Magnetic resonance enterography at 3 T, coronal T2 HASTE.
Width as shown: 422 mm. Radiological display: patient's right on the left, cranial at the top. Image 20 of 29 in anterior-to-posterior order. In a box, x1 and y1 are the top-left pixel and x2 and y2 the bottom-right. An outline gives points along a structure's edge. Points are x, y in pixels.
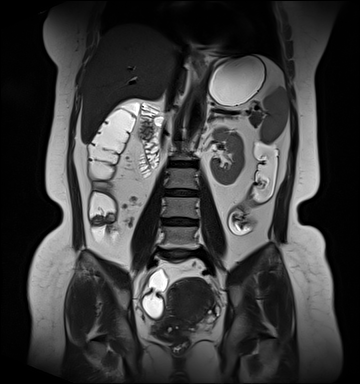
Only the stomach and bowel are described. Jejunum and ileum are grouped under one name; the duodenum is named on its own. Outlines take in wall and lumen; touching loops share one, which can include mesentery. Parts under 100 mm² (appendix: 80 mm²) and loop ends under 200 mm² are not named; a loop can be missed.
The slice passes through the stomach to the left of the midline, the duodenum to the right of the midline, the small intestine to the right of the midline, the cecum to the right of the midline, the ascending colon to the right of the midline, the descending colon to the left of the midline, the sigmoid colon to the right of the midline and the rectum.
{"stomach": "box x1=207 y1=55 x2=265 y2=106", "duodenum": "box x1=138 y1=102 x2=159 y2=169", "small intestine": "outline 115,214 117,216 116,221 112,224 108,223 105,218 106,216; outline 141,154 144,155 144,161 150,171 150,174 146,177 142,176 140,170 139,161", "cecum": "outline 96,217 103,217 108,224 113,225 115,228 108,234 105,232 103,238 99,243 90,233 89,221", "ascending colon": "outline 133,101 139,103 136,122 124,152 119,155 115,166 116,171 110,179 110,189 112,196 118,204 118,213 108,214 105,217 96,216 88,220 87,201 92,189 92,183 87,175 87,145 106,117 121,105", "descending colon": "outline 257,140 261,140 265,144 272,143 278,147 277,182 269,201 244,213 246,219 252,218 255,221 252,230 243,235 236,235 229,230 226,223 227,214 246,196 245,194 252,184 253,173 258,162 252,154 252,144", "sigmoid colon": "box x1=140 y1=268 x2=169 y2=320", "rectum": "box x1=171 y1=336 x2=189 y2=355"}